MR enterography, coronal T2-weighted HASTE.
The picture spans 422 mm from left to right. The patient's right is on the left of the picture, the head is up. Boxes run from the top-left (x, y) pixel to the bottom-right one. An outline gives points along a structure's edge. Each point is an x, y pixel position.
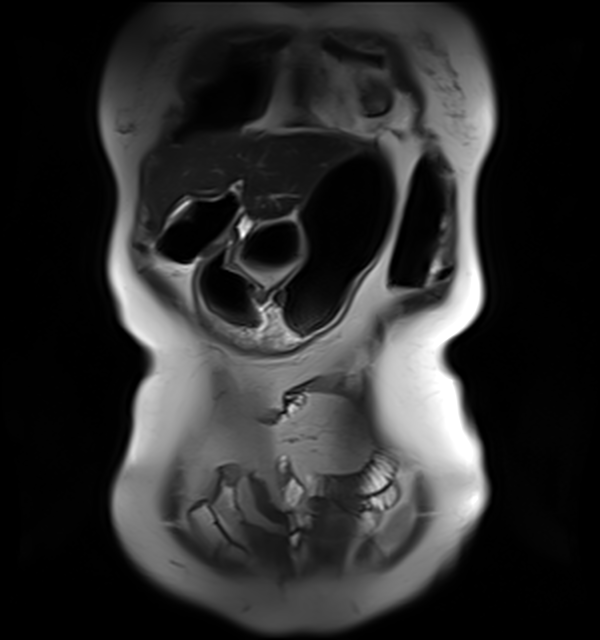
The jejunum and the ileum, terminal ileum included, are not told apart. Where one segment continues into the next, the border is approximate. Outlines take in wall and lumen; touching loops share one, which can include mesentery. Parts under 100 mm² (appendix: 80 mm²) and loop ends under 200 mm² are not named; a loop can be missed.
{"stomach": "outline 364,140 377,142 389,156 397,182 397,205 379,263 359,286 343,321 313,345 283,359 248,359 214,339 198,321 190,295 190,276 196,264 233,236 239,240 235,246 235,263 262,286 273,288 284,274 300,265 308,249 306,232 296,220 314,184 348,146", "duodenum": "box (232, 214) to (253, 239)", "small intestine": "outline 222,464 237,464 237,505 247,532 245,561 208,549 188,517 190,508 196,502 209,502 214,497 218,485 216,470; outline 280,454 287,456 285,471 294,480 299,480 303,488 303,499 293,509 311,516 311,523 301,526 303,537 297,547 290,545 290,532 285,527 272,525 265,515 258,513 256,496 250,487 250,476 257,474 259,481 267,486 273,509 280,516 294,511 286,507 286,502 280,495 282,480 276,473; outline 326,374 343,376 347,380 345,387 337,393 308,393 305,403 295,413 282,417 273,425 260,421 262,412 268,408 282,407 282,394 288,388 314,376; outline 382,448 389,448 397,454 399,467 395,479 401,495 393,507 381,514 377,527 371,531 360,531 354,527 352,518 356,513 355,499 333,495 306,495 308,476 319,474 323,478 330,474 359,472 370,456", "transverse colon": "outline 226,194 235,196 239,207 223,235 213,245 202,249 191,263 185,265 166,261 156,253 156,240 172,216 177,216 186,204 199,202 202,198 213,200; box (240, 220) to (299, 269); box (388, 154) to (445, 287)", "sigmoid colon": "outline 402,502 411,506 405,523 391,541 374,547 367,563 358,569 354,565 354,554 366,540 382,533 388,518"}